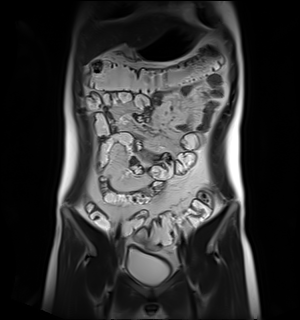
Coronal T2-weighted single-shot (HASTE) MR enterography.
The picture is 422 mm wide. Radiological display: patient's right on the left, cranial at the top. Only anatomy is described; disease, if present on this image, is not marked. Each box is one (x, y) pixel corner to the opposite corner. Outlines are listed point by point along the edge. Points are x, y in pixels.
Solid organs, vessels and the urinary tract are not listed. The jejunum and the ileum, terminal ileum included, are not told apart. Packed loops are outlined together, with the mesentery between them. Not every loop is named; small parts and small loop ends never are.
Seen on this image: the stomach, the small intestine on both sides of the midline, the transverse colon on both sides of the midline and the sigmoid colon.
Stomach: outline 180,22 185,22 200,27 206,31 206,33 197,41 189,52 179,58 164,62 146,61 137,57 135,49 148,45 168,28.
The small intestine appears in 5 parts: outline 84,193 87,193 92,199 91,201 95,203 106,214 111,225 110,229 102,229 96,225 88,216 88,214 83,206; outline 167,90 171,91 163,96 160,105 154,108 151,115 151,121 147,128 144,127 141,123 137,122 131,116 131,114 134,112 140,112 132,101 113,105 108,110 112,114 115,120 115,125 119,131 127,131 135,137 140,138 143,147 150,152 156,154 169,152 172,157 175,158 178,153 185,150 180,145 180,139 186,132 178,129 177,126 186,124 190,114 193,120 192,130 194,131 202,120 205,104 210,100 217,101 219,104 211,116 209,127 202,134 205,137 205,140 199,148 194,151 197,155 195,164 185,174 174,175 169,178 165,182 163,188 146,203 140,204 131,202 125,205 119,205 105,202 98,186 98,177 101,175 107,177 111,186 119,192 137,191 151,184 154,179 146,172 142,174 134,174 128,170 131,155 118,142 115,142 112,145 108,153 109,160 103,170 100,173 96,171 96,157 99,144 93,126 92,115 84,102 85,97 91,91 99,94 105,92 128,91 134,94 149,96 155,92 165,92, minus the area inside outline 136,155 137,155 143,161 145,161 146,162 149,163 150,164 149,165 146,165 145,166 144,165 143,165 141,163 140,160 138,158 138,157; outline 141,209 146,209 149,213 144,223 130,235 123,236 120,230 120,223 128,219 134,213; box (180, 85) to (192, 96); box (206, 73) to (223, 98).
The transverse colon is seen at outline 206,44 215,46 224,56 225,61 218,70 211,73 201,81 193,84 185,84 177,88 167,89 165,91 158,90 148,95 143,93 134,93 128,90 100,91 88,87 85,82 85,77 89,71 91,62 97,59 126,65 135,69 165,68 196,55 199,49.
The sigmoid colon is seen at outline 200,189 209,197 211,197 213,194 214,195 214,208 211,214 197,226 192,226 188,222 185,222 179,228 173,242 169,245 163,246 156,251 149,250 143,244 135,242 131,239 132,235 142,225 148,227 152,219 156,218 159,214 165,211 170,211 176,216 182,215 182,210 189,207 190,202.